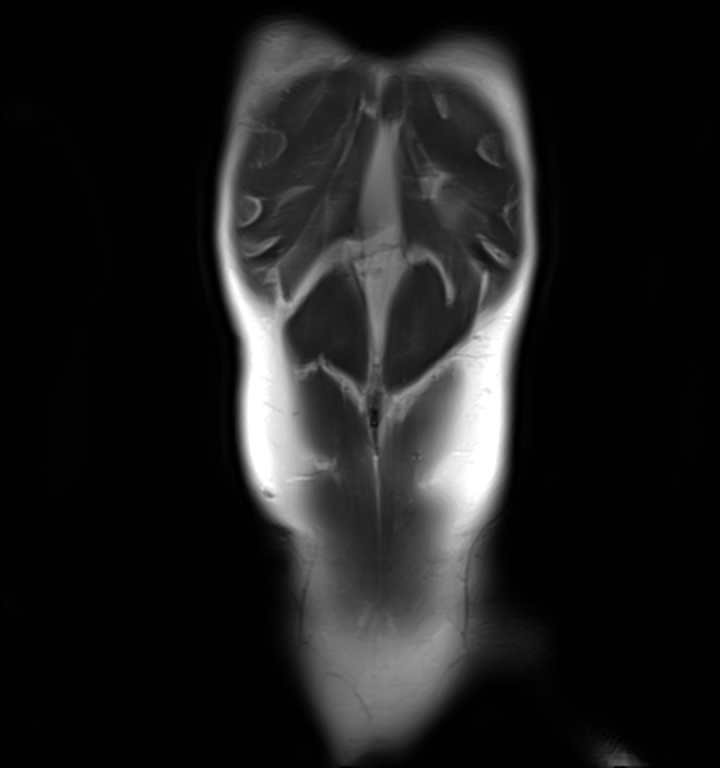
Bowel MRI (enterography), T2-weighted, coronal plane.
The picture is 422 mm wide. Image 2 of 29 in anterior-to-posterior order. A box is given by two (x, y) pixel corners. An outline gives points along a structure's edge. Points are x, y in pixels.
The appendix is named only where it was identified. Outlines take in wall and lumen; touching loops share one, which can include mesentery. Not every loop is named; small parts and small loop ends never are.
None of the segments from stomach to rectum is seen here.